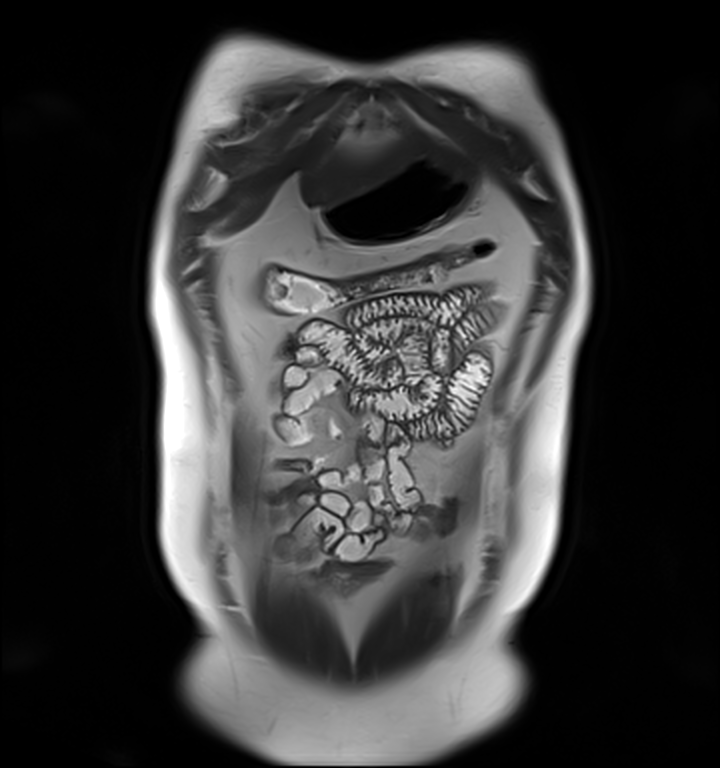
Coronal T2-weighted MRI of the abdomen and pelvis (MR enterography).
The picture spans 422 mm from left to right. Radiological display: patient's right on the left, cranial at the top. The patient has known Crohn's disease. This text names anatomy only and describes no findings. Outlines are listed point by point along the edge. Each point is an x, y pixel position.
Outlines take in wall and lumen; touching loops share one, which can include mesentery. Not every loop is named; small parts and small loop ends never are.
This slice shows the stomach, the small intestine on both sides of the midline and the transverse colon on both sides of the midline.
The stomach is seen at outline 432,148 461,150 479,172 479,187 463,211 423,235 373,247 354,247 326,227 320,217 322,210 361,196 376,182 385,182.
The small intestine is seen at outline 480,282 495,286 495,293 485,301 501,304 507,315 499,327 483,336 493,358 493,369 477,419 455,436 451,449 438,449 429,439 412,439 403,458 415,478 415,487 426,500 439,504 443,510 446,498 455,498 455,527 447,535 440,535 429,515 414,513 413,533 394,535 386,531 385,543 376,545 373,555 361,561 338,561 333,551 324,551 322,538 328,532 321,527 305,539 298,537 294,524 310,508 298,505 294,496 306,488 317,488 316,476 272,471 272,462 276,458 311,460 319,456 322,470 337,468 343,472 346,466 358,463 356,440 370,426 360,423 360,414 348,409 346,390 352,382 342,377 333,395 318,401 311,411 295,416 307,424 309,445 288,447 276,437 272,416 282,413 288,393 278,380 284,366 298,363 287,357 276,359 276,346 288,332 295,334 298,326 310,318 325,318 343,326 346,310 358,300 412,290 433,290 441,296 444,290 458,284 477,286, minus the area inside outline 318,352 325,358 325,361 327,362 327,365 331,369 326,369 325,371 320,371 319,373 316,373 313,377 310,377 308,379 308,372 311,372 312,370 315,370 316,366 318,365, outline 382,478 387,478 387,487 389,488 391,499 395,504 395,509 389,501 386,501 386,488 380,483 and outline 362,484 367,486 367,499 365,501 360,499 355,503 348,503 344,494 347,494 348,490 357,488.
The transverse colon is seen at outline 478,238 491,238 499,244 497,253 489,261 472,265 449,277 344,301 327,313 312,313 305,317 278,315 260,305 252,295 254,278 262,266 270,262 324,278 343,278 405,264 450,244 463,244.